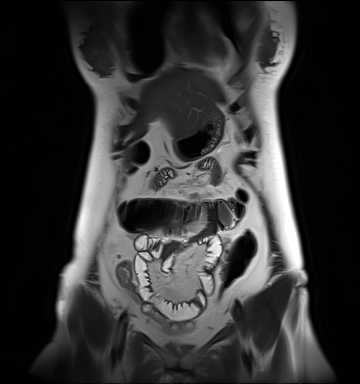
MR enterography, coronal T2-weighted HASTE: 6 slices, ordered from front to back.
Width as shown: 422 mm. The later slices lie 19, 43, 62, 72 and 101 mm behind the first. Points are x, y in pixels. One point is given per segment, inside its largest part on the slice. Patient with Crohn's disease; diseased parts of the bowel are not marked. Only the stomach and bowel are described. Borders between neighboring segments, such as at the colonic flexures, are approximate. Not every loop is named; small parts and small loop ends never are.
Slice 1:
Stomach (194, 146), small intestine (216, 244), transverse colon (175, 218), descending colon (239, 256), sigmoid colon (226, 280).
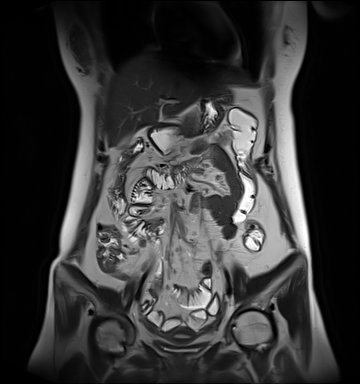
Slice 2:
Stomach (213, 107), small intestine (146, 198), appendix (118, 275), cecum (107, 262), ascending colon (108, 236), transverse colon (244, 123), descending colon (253, 239), sigmoid colon (213, 308).
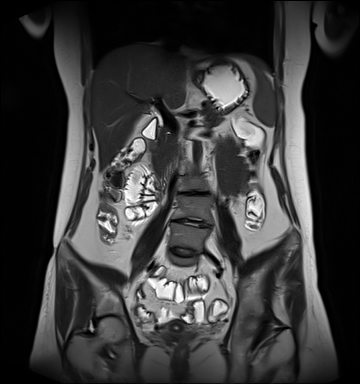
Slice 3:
Stomach (224, 83), duodenum (150, 131), small intestine (179, 296), ascending colon (107, 217), transverse colon (135, 151), descending colon (253, 137), sigmoid colon (218, 307).
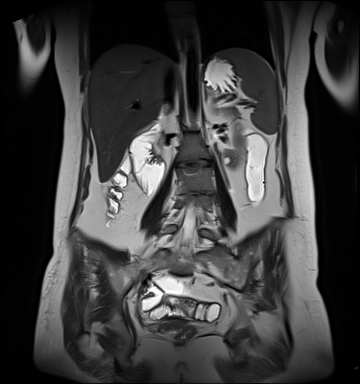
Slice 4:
Stomach (219, 75), duodenum (148, 169), small intestine (155, 299), ascending colon (114, 194), descending colon (257, 146), sigmoid colon (209, 312), rectum (189, 332).
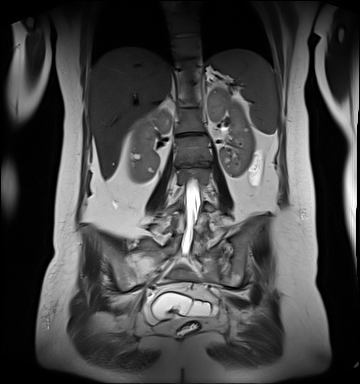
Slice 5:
Stomach (212, 76), descending colon (255, 172), sigmoid colon (184, 305), rectum (161, 306).
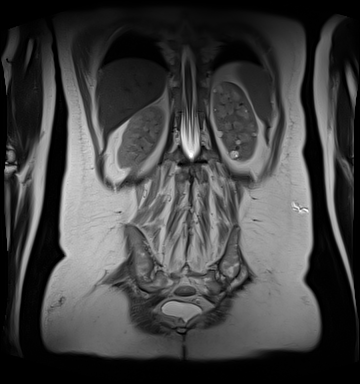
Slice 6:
Rectum (185, 311).
Summary: stomach on slices 1, 2, 3, 4 and 5; duodenum on slices 3 and 4; small intestine on slices 1, 2, 3 and 4; appendix on slice 2; cecum on slice 2; ascending colon on slices 2, 3 and 4; transverse colon on slices 1, 2 and 3; descending colon on slices 1, 2, 3, 4 and 5; sigmoid colon on slices 1, 2, 3, 4 and 5; rectum on slices 4, 5 and 6.